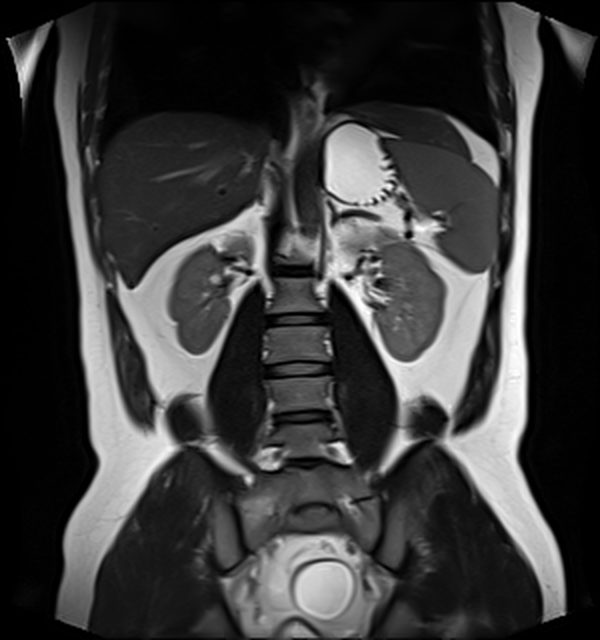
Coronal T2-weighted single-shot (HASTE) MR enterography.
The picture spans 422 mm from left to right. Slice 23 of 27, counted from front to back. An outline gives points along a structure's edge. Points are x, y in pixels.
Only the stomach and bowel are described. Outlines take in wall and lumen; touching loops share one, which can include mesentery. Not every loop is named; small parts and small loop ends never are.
This slice shows the stomach and the rectum.
The stomach is seen at outline 342,120 357,120 381,136 399,174 399,185 387,201 373,205 346,205 334,201 322,189 320,140.
The rectum lies in 2 separate regions: outline 290,616 299,616 309,622 319,630 323,639 272,639 278,626; outline 308,558 335,558 357,574 357,593 349,609 337,619 314,619 290,601 292,572 303,566.